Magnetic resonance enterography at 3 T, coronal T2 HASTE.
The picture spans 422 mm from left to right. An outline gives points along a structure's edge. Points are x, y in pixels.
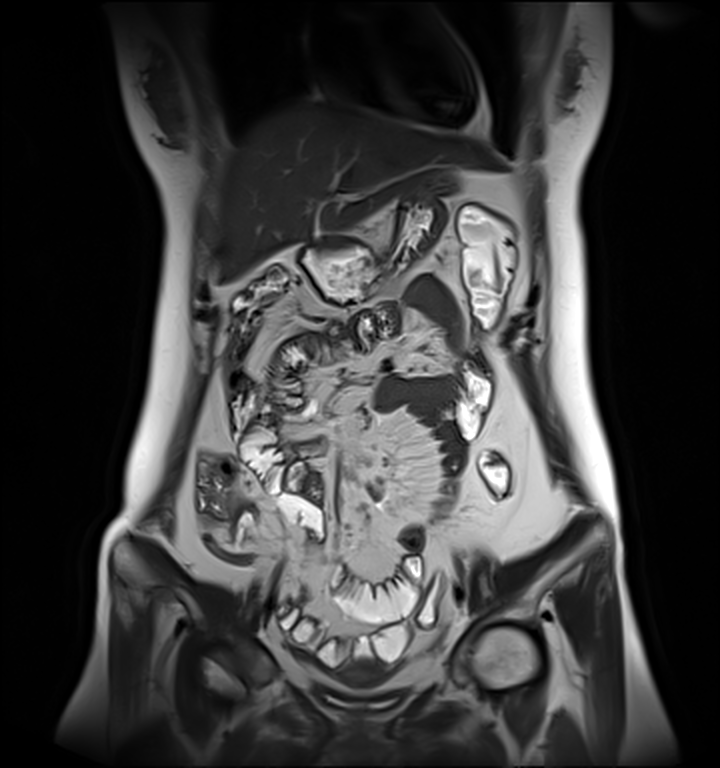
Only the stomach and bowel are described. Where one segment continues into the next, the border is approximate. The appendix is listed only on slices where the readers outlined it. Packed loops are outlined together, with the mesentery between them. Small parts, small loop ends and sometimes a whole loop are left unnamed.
This slice shows the stomach on both sides of the midline, the small intestine (jejunum and ileum) on both sides of the midline, the appendix on the patient's right, the cecum on the patient's right, the ascending colon on the patient's right, the transverse colon on both sides of the midline, the descending colon on the patient's left and the sigmoid colon on the patient's left.
Stomach: outline (428, 170) (451, 174) (459, 182) (459, 191) (443, 198) (449, 217) (435, 245) (405, 273) (390, 277) (383, 291) (365, 303) (338, 307) (322, 301) (296, 265) (296, 250) (324, 236) (357, 236) (378, 256) (391, 250) (396, 204).
The small intestine (jejunum and ileum) appears in 3 parts: outline (232, 490) (251, 500) (259, 510) (257, 527) (245, 551) (224, 547) (226, 528) (216, 525) (230, 519) (230, 512) (224, 509) (222, 502) (230, 499); outline (422, 274) (433, 274) (449, 288) (463, 316) (467, 337) (471, 334) (477, 342) (477, 351) (459, 366) (459, 383) (441, 412) (444, 420) (457, 424) (461, 439) (469, 444) (467, 465) (457, 478) (457, 501) (443, 519) (434, 519) (434, 502) (444, 479) (438, 442) (405, 409) (385, 415) (372, 409) (376, 386) (392, 372) (406, 378) (425, 378) (454, 371) (458, 358) (446, 347) (444, 332) (419, 311) (406, 309) (399, 337) (382, 339) (369, 353) (350, 355) (335, 365) (308, 369) (303, 374) (305, 395) (319, 404) (319, 413) (305, 423) (284, 423) (279, 430) (284, 442) (301, 442) (318, 434) (329, 440) (329, 451) (317, 464) (325, 484) (327, 535) (323, 543) (314, 543) (301, 527) (282, 521) (274, 498) (236, 459) (236, 444) (228, 425) (226, 386) (230, 394) (239, 394) (246, 387) (244, 376) (263, 384) (268, 360) (284, 338) (302, 328) (317, 330) (330, 318) (347, 320) (386, 300) (397, 302) (408, 284); outline (410, 524) (419, 524) (425, 530) (421, 552) (425, 573) (421, 601) (409, 618) (413, 637) (407, 649) (393, 663) (362, 659) (326, 669) (278, 627) (278, 604) (295, 598) (303, 588) (307, 592) (303, 613) (317, 618) (328, 636) (355, 638) (373, 632) (373, 625) (356, 621) (338, 609) (328, 589) (330, 574) (336, 564) (345, 564) (356, 576) (372, 584) (391, 576) (406, 553) (396, 539) (398, 532).
The appendix occupies outline (200, 532) (209, 532) (215, 543) (224, 548) (255, 552) (255, 563) (249, 567) (222, 563) (210, 555) (210, 550) (200, 541).
The cecum is seen at outline (212, 500) (223, 504) (223, 509) (229, 512) (229, 519) (218, 521) (211, 533) (200, 531) (198, 541) (196, 520) (208, 511) (208, 502).
Ascending colon: outline (200, 450) (231, 456) (237, 464) (237, 475) (229, 499) (208, 501) (207, 511) (198, 515) (194, 490) (196, 456).
The transverse colon lies in 3 separate regions: outline (274, 264) (287, 270) (289, 287) (285, 293) (276, 295) (269, 307) (259, 308) (263, 323) (247, 346) (241, 362) (245, 387) (239, 393) (230, 393) (230, 358) (226, 348) (234, 333) (230, 323) (232, 300) (250, 280) (261, 276) (268, 266); outline (478, 344) (495, 376) (495, 399) (483, 431) (468, 443) (462, 439) (458, 424) (444, 419) (442, 412) (460, 383) (460, 366) (478, 351); outline (464, 202) (479, 202) (507, 216) (517, 228) (519, 263) (503, 317) (491, 333) (480, 333) (472, 327) (460, 281) (460, 242) (454, 231) (454, 216).
The descending colon occupies outline (486, 448) (497, 450) (511, 466) (513, 493) (499, 501) (488, 491) (476, 463) (478, 452).
The sigmoid colon is seen at outline (436, 570) (445, 576) (439, 617) (435, 627) (420, 629) (414, 623) (414, 614).